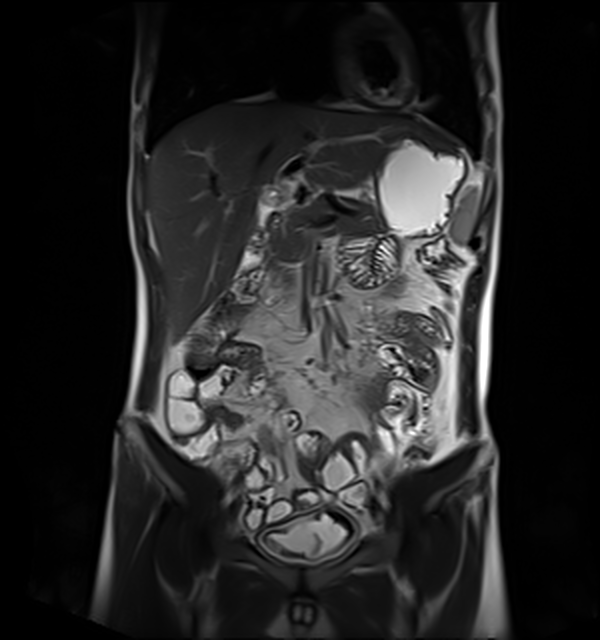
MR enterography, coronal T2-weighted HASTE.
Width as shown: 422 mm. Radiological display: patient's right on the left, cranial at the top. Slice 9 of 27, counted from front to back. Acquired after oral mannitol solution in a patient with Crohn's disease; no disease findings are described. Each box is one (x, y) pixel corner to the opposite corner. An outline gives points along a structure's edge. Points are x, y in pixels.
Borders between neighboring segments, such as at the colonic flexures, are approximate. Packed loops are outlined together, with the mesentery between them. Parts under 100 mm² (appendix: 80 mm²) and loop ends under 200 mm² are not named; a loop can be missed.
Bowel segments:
- Stomach: box (374, 136) to (469, 239)
- Duodenum: box (264, 210) to (281, 231); outline 370,234 377,238 375,247 352,259 342,273 336,267 336,248 340,238
- Small intestine: outline 228,290 235,294 238,302 253,304 253,311 237,326 231,339 238,344 253,342 261,346 271,385 263,395 248,397 246,376 240,373 213,403 243,416 243,425 235,431 221,430 224,442 251,438 259,444 260,424 265,424 275,436 287,470 287,477 273,484 278,498 289,498 296,488 310,485 298,471 294,432 282,425 282,412 299,412 300,432 319,430 332,442 348,432 372,437 372,410 366,396 374,378 382,371 374,348 384,340 392,339 386,335 384,324 398,310 427,314 443,344 443,349 437,350 439,383 431,394 423,435 415,443 402,443 396,439 395,457 383,449 374,449 363,473 353,483 344,485 329,501 307,511 298,511 281,523 264,525 255,531 248,529 242,519 248,506 238,466 221,453 203,461 184,457 164,421 166,378 174,370 186,371 176,344 194,329 196,322; outline 384,234 395,236 401,244 399,273 405,276 405,283 397,295 388,295 384,291 387,285 380,285 375,289 356,289 338,271 343,274 352,260 363,256 368,250 371,252 378,241 376,236
- Ascending colon: box (230, 266) to (265, 303)
- Transverse colon: outline 424,266 439,268 449,274 449,291 453,300 451,313 444,309 442,292 438,284 431,275 426,275 422,271; outline 430,304 435,304 449,320 451,328 451,345 449,347 442,343 438,335 434,314 428,309
- Descending colon: outline 440,234 445,236 451,251 465,262 463,267 444,271 414,257 416,248 419,250 422,244 433,242
- Sigmoid colon: outline 358,478 367,480 371,497 367,507 354,511 342,505 334,496; outline 426,432 435,442 433,455 427,461 408,465 404,461 402,450 408,444 415,444